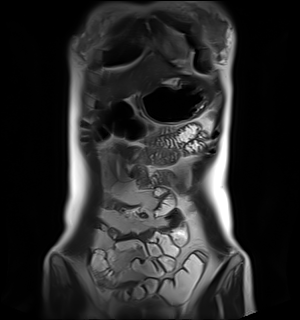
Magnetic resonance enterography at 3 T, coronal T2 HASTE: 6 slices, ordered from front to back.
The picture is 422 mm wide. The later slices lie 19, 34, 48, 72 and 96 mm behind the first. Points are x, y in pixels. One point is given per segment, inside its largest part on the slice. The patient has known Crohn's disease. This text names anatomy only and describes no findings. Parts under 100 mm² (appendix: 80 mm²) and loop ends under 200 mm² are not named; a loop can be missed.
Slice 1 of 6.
Stomach (179, 103), small intestine (182, 233), transverse colon (118, 118), sigmoid colon (175, 291).
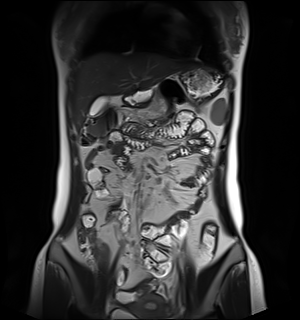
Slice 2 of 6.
Stomach (201, 84), small intestine (183, 232), cecum (85, 246), ascending colon (92, 232), transverse colon (98, 127), descending colon (210, 230), sigmoid colon (208, 248).
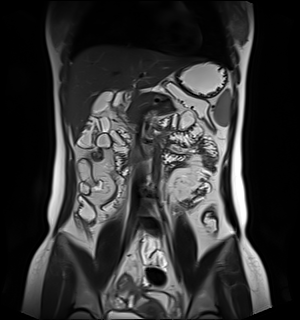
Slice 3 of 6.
Stomach (206, 79), duodenum (125, 97), small intestine (169, 159), appendix (87, 231), ascending colon (78, 222), transverse colon (94, 125), descending colon (209, 219), sigmoid colon (170, 303).
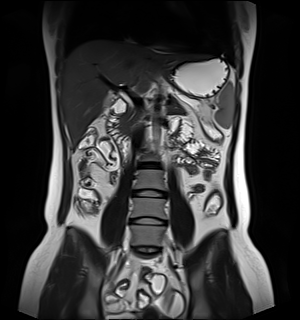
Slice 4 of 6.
Stomach (203, 79), duodenum (122, 142), small intestine (89, 195), appendix (80, 215), ascending colon (76, 204), transverse colon (91, 136), descending colon (211, 131), sigmoid colon (172, 303).
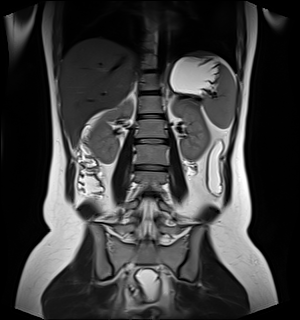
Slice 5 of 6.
Stomach (192, 75), small intestine (191, 169), ascending colon (90, 185), transverse colon (87, 128), descending colon (214, 181), sigmoid colon (144, 277), rectum (150, 294).
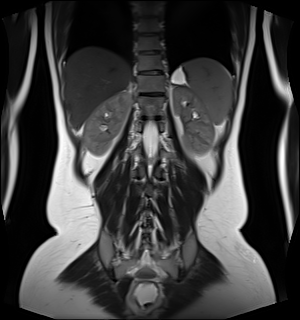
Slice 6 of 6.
Stomach (178, 77), rectum (146, 293).
In order along the tract: stomach on slices 1, 2, 3, 4, 5 and 6; duodenum on slices 3 and 4; small intestine on slices 1, 2, 3, 4 and 5; appendix on slices 3 and 4; cecum on slice 2; ascending colon on slices 2, 3, 4 and 5; transverse colon on slices 1, 2, 3, 4 and 5; descending colon on slices 2, 3, 4 and 5; sigmoid colon on slices 1, 2, 3, 4 and 5; rectum on slices 5 and 6.